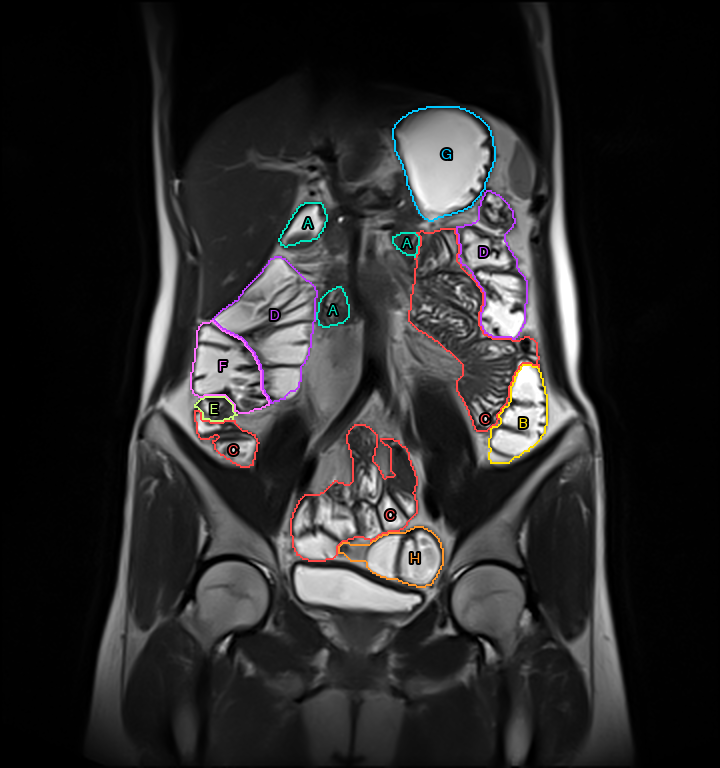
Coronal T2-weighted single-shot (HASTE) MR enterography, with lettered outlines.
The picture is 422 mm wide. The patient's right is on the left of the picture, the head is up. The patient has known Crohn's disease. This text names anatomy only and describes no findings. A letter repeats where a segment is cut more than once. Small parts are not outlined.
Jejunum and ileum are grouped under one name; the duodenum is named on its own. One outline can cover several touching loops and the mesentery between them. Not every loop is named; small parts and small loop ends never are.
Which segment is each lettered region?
A: duodenum
B: descending colon
C: jejunum/ileum
D: transverse colon
E: cecum
F: ascending colon
G: stomach
H: sigmoid colon